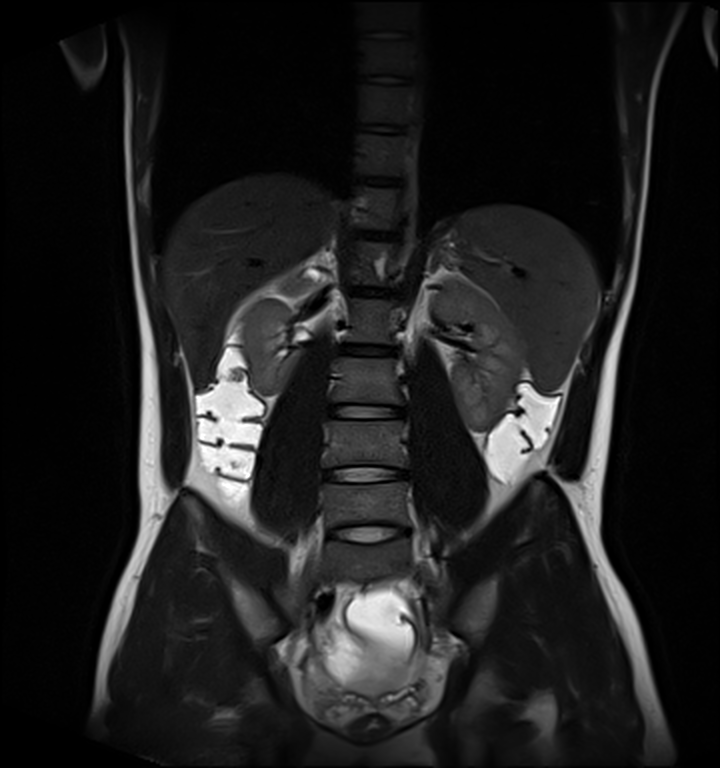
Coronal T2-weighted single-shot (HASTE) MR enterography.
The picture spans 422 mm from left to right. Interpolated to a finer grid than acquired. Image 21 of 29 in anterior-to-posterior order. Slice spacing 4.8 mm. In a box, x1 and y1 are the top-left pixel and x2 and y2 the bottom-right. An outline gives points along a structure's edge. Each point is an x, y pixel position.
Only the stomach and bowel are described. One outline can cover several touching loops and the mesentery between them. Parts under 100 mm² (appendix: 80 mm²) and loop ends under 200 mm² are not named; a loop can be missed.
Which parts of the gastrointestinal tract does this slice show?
The slice passes through the ascending colon on the right side, the descending colon on the left side, the sigmoid colon and the rectum.
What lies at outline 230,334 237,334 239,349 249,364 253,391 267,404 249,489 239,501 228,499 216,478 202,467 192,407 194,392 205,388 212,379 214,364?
Ascending colon.
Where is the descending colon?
Outline 520,380 529,380 542,394 559,392 561,407 545,447 531,454 511,483 498,483 486,469 482,444 494,422 514,407 514,386.
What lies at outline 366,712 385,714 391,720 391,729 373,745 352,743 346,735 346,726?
Rectum.
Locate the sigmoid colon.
Box x1=342 y1=586 x2=417 y2=657.